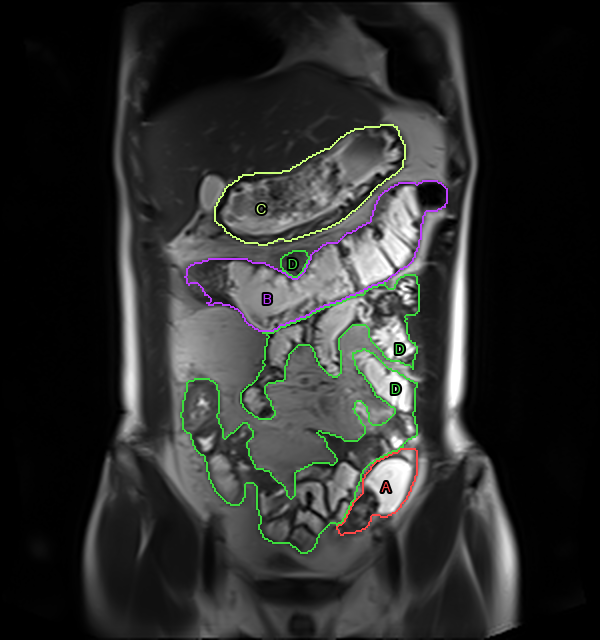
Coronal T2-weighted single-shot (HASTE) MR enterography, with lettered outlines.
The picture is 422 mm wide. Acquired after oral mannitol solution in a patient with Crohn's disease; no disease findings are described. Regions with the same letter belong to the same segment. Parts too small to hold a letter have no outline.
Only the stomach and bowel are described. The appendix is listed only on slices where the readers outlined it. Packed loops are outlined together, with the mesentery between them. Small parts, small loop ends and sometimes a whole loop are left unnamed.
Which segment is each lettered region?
A: sigmoid colon
B: transverse colon
C: stomach
D: jejunum/ileum